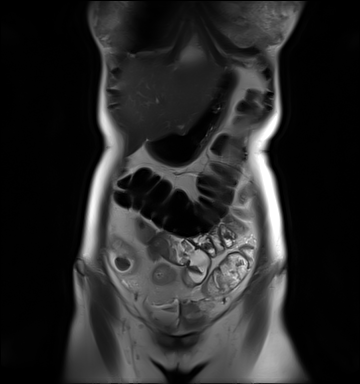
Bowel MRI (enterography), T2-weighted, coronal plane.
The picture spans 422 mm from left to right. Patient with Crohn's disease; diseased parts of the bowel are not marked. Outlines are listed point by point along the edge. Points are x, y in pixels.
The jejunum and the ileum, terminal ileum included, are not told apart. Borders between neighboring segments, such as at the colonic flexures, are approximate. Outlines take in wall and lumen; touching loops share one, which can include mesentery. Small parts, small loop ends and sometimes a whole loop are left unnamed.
This slice shows the stomach on both sides of the midline, the small intestine on both sides of the midline, the cecum on the patient's right, the transverse colon on both sides of the midline and the sigmoid colon on the patient's left.
Stomach: outline 228,67 235,71 237,82 228,96 230,102 227,110 199,155 193,161 183,166 172,166 153,157 146,147 147,143 171,132 183,134 214,98 218,90 220,76 224,69.
The small intestine appears in 2 parts: outline 226,211 226,213 224,215 225,217 232,216 239,221 242,222 246,227 246,230 243,233 237,235 235,241 231,247 226,248 222,252 218,253 214,257 211,259 210,266 205,278 199,284 195,285 192,288 189,288 183,282 183,281 180,277 180,274 183,269 182,265 174,264 168,261 165,258 164,258 160,255 156,258 152,258 149,256 148,254 149,249 146,245 146,244 144,243 143,241 140,238 138,233 138,228 136,224 136,220 140,219 144,222 145,222 153,230 155,235 157,235 161,232 168,234 168,231 180,237 191,237 200,233 206,232 213,224 214,224 218,220 219,220 226,213; outline 162,263 166,263 173,269 177,273 177,277 170,283 159,285 152,281 151,273.
Cecum: outline 112,236 122,240 136,253 138,267 135,272 123,275 116,274 111,270 105,256 105,245.
The transverse colon appears in 3 parts: outline 212,163 219,163 226,169 234,165 238,168 239,172 235,177 235,185 231,187 233,190 232,200 224,205 226,207 225,213 206,231 191,236 177,235 156,225 150,219 143,216 139,211 118,205 113,199 117,181 122,176 131,174 139,168 146,167 163,179 169,181 173,190 183,190 192,203 199,203 200,197 214,203 218,202 217,198 207,196 197,188 197,178 200,174 215,177 217,175 211,168; outline 221,133 228,134 240,145 242,151 239,155 234,156 229,151 226,154 219,156 210,150 213,141; outline 248,90 256,90 260,93 260,97 257,102 259,109 252,116 242,117 236,111 236,105 245,98.
The sigmoid colon occupies outline 249,236 254,238 254,257 245,277 228,292 214,297 203,294 201,288 212,271 228,253 237,251 239,247 244,245.